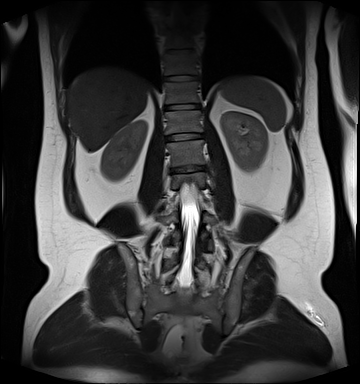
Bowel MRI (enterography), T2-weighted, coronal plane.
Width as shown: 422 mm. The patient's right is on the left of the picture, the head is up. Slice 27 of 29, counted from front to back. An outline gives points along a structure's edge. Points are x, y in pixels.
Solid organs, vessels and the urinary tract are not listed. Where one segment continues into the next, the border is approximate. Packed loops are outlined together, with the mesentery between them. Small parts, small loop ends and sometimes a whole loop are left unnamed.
Seen on this image: the rectum.
Bowel segments:
- Rectum: outline (176, 324) (182, 325) (185, 329) (183, 349) (178, 355) (167, 357) (162, 353) (162, 344) (168, 330)